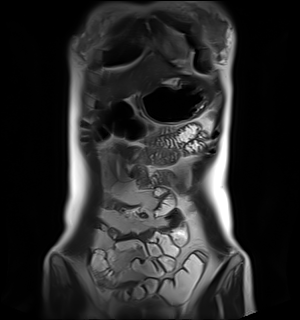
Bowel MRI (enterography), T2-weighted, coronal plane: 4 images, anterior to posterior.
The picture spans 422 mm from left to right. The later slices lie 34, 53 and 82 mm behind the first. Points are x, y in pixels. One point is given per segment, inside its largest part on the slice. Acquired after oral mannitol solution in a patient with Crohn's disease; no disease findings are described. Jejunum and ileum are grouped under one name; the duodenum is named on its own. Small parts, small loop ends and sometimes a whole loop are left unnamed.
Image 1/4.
Stomach (179, 103), jejunum/ileum (182, 233), transverse colon (118, 118), sigmoid colon (175, 291).
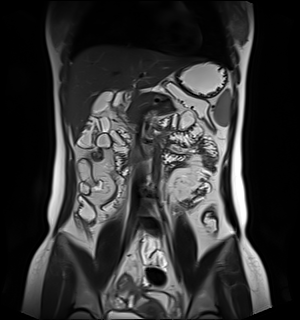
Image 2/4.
Stomach (206, 79), duodenum (125, 97), jejunum/ileum (169, 159), appendix (87, 231), ascending colon (78, 222), transverse colon (94, 125), descending colon (209, 219), sigmoid colon (170, 303).
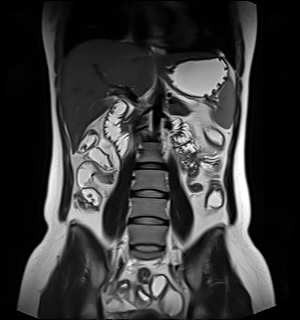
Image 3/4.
Stomach (203, 78), duodenum (114, 130), jejunum/ileum (190, 146), appendix (76, 206), ascending colon (83, 204), transverse colon (91, 138), descending colon (214, 199), sigmoid colon (172, 301).
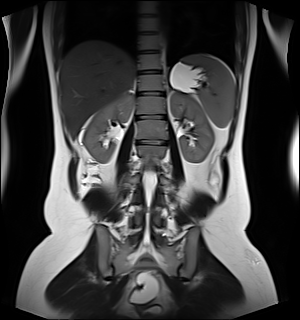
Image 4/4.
Stomach (187, 78), ascending colon (90, 178), descending colon (213, 177), sigmoid colon (142, 278), rectum (142, 296).
Summary: stomach on images 1, 2, 3 and 4; duodenum on images 2 and 3; jejunum/ileum on images 1, 2 and 3; appendix on images 2 and 3; ascending colon on images 2, 3 and 4; transverse colon on images 1, 2 and 3; descending colon on images 2, 3 and 4; sigmoid colon on images 1, 2, 3 and 4; rectum on image 4.